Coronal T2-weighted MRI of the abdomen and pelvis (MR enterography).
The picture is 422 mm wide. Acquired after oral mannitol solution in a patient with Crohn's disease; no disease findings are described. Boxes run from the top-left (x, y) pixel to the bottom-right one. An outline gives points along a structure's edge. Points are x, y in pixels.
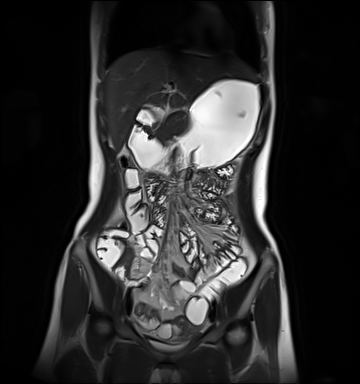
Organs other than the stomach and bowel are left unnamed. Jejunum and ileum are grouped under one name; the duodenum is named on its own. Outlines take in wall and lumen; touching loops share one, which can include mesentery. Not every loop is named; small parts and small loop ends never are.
Seen on this image: the stomach on both sides of the midline, the duodenum to the right of the midline, the small intestine on both sides of the midline, the cecum to the right of the midline, the ascending colon to the right of the midline, the transverse colon on both sides of the midline and the sigmoid colon.
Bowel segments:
- Stomach: outline 220,78 245,79 254,83 261,82 261,109 256,131 248,145 241,151 236,159 216,168 215,170 196,170 190,167 173,176 163,175 155,171 146,172 140,169 134,157 126,147 126,141 132,124 137,123 144,128 148,127 152,135 158,137 162,142 166,140 171,133 177,136 186,128 187,111 191,102 208,84
- Duodenum: box (135, 107) to (157, 129)
- Small intestine: outline 151,172 155,172 160,177 162,176 166,179 173,178 176,182 168,191 168,221 160,238 156,240 158,256 152,266 149,280 137,287 128,288 120,282 113,269 121,262 127,249 131,248 133,258 128,269 129,277 140,279 148,273 151,264 138,255 140,247 135,243 135,235 140,235 149,225 156,221 153,216 152,207 144,192 144,180; outline 138,300 142,300 157,309 163,320 183,315 194,325 197,325 197,328 186,341 168,342 156,336 152,331 141,328 135,323 133,319 133,305; outline 228,164 236,165 236,175 228,182 224,194 220,194 219,196 224,199 224,202 234,214 234,222 240,230 238,244 242,248 242,251 222,269 206,279 197,290 181,304 176,304 173,302 169,292 169,285 179,278 179,276 173,272 172,261 174,261 178,267 182,267 185,272 191,266 185,260 180,250 178,233 181,217 186,217 187,223 201,240 206,254 217,249 212,244 213,240 224,244 223,232 228,227 226,224 201,221 197,218 194,208 204,207 200,199 190,191 190,187 193,183 191,178 194,175 207,178 208,172 215,171, excluding the area inside outline 222,209 224,210 224,216 221,217 222,216
- Cecum: box (94, 236) to (126, 270)
- Ascending colon: box (99, 219) to (129, 238)
- Transverse colon: outline 121,154 124,154 125,157 131,160 136,166 140,181 139,186 141,187 143,195 142,202 146,203 152,210 154,220 140,234 132,234 129,231 129,223 121,207 123,194 122,173 119,168 119,156; outline 230,193 235,193 236,195 237,217 235,217 235,214 228,205 229,200 226,198 226,196
- Sigmoid colon: outline 238,256 244,256 247,259 248,267 245,273 236,282 226,286 220,292 218,300 211,301 211,309 200,325 194,324 183,313 183,308 187,301 206,280 218,274